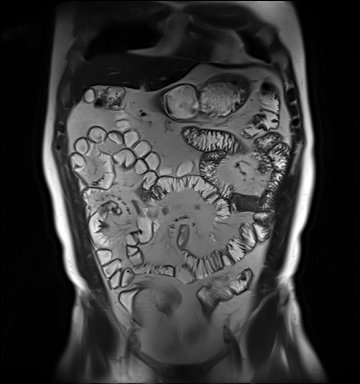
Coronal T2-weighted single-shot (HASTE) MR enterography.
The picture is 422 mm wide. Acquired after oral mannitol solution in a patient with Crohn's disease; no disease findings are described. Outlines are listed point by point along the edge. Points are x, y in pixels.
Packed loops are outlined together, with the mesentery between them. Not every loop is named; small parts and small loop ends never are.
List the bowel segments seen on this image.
Seen on this image: the stomach on both sides of the midline, the small bowel on both sides of the midline, the transverse colon on both sides of the midline and the sigmoid colon on both sides of the midline.
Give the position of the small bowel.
Outline 92,126 99,126 107,132 112,130 119,131 123,135 125,145 128,146 136,157 147,165 148,170 164,176 185,176 198,172 198,163 202,152 185,142 181,135 183,127 196,126 227,131 240,141 245,150 227,155 220,161 216,167 217,179 220,184 232,185 235,192 256,196 259,196 266,188 270,174 262,174 257,170 259,160 254,154 253,142 258,134 266,132 279,133 283,141 289,146 290,152 287,169 272,201 274,213 268,237 263,242 258,243 241,260 202,279 185,283 173,276 163,275 154,277 136,274 132,284 123,288 110,288 97,260 87,229 86,203 80,187 80,178 74,171 70,161 70,155 74,151 74,141 79,137 85,137 89,128, excluding the area inside outline 106,142 109,142 112,145 112,151 98,150 96,153 98,159 101,162 103,172 98,178 87,182 82,177 82,174 87,165 85,157 92,154 98,144 103,144, outline 116,166 123,170 133,170 141,177 141,182 135,190 135,193 143,205 140,206 135,201 133,202 138,217 136,220 136,229 128,232 124,237 125,255 130,263 130,266 125,267 123,266 121,259 115,257 111,249 108,247 109,240 104,231 107,227 106,220 108,216 110,214 120,216 123,211 122,208 113,199 108,199 96,207 93,207 88,202 91,194 107,191 114,184 and outline 185,189 191,189 198,193 206,203 212,205 215,209 208,232 208,239 211,242 216,239 215,235 220,221 227,219 233,213 251,212 252,221 250,223 242,222 238,227 237,235 231,237 221,248 214,249 203,256 197,256 185,248 189,238 189,228 186,224 182,224 178,229 175,243 182,251 183,262 178,267 172,264 156,266 153,263 145,263 144,255 139,245 149,242 160,227 160,222 156,218 158,202 169,193 180,192.
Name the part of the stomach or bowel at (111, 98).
Transverse colon.
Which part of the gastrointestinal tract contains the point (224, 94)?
Stomach.